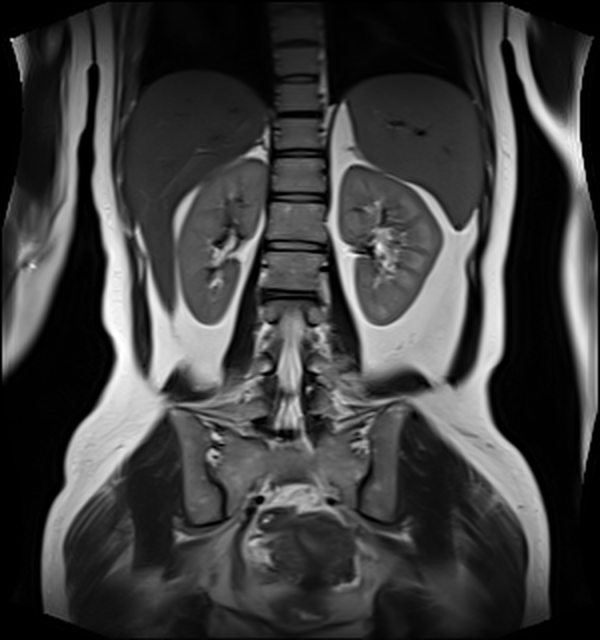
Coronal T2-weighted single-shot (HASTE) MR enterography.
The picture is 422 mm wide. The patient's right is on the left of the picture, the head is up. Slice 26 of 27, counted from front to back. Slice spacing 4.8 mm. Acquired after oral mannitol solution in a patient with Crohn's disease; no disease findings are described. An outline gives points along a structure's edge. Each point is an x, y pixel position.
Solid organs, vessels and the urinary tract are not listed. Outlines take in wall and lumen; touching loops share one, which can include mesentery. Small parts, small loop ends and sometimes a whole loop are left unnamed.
Seen on this image: the sigmoid colon and the rectum.
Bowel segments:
- Sigmoid colon: outline 284,506 295,506 297,509 283,525 269,533 258,527 258,516 262,510
- Rectum: outline 276,596 291,596 325,608 329,619 313,625 288,625 268,607 268,602